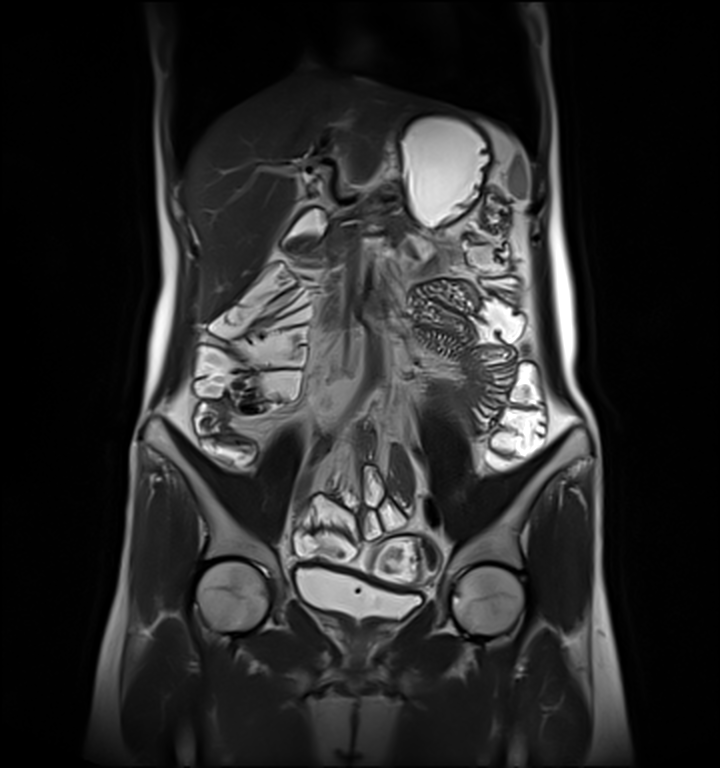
Bowel MRI (enterography), T2-weighted, coronal plane.
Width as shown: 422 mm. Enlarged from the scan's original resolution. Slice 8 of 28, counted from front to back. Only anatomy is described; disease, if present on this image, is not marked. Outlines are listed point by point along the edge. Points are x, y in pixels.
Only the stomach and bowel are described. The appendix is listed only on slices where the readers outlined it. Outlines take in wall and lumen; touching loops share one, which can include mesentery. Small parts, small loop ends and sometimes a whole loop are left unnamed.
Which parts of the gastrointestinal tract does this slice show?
Seen on this image: the stomach on both sides, the duodenum on the right side, the small bowel on both sides, the cecum on the right side, the ascending colon on the right side, the transverse colon on both sides, the descending colon on the left side and the sigmoid colon.
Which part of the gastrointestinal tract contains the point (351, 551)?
Small bowel.
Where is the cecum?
Outline 204,398 225,400 231,412 231,421 226,425 224,420 218,415 218,412 206,405 205,401 202,401.
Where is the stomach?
Outline 282,236 284,240 289,240 290,238 317,240 317,245 309,252 309,255 290,257 283,251 280,251 278,247 278,242; outline 432,112 457,114 475,122 491,140 493,163 481,197 467,215 447,227 422,231 406,211 396,142 412,118; outline 402,234 415,234 437,248 431,259 415,272 415,277 396,269 396,244 402,239.
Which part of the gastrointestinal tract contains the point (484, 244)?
Transverse colon.